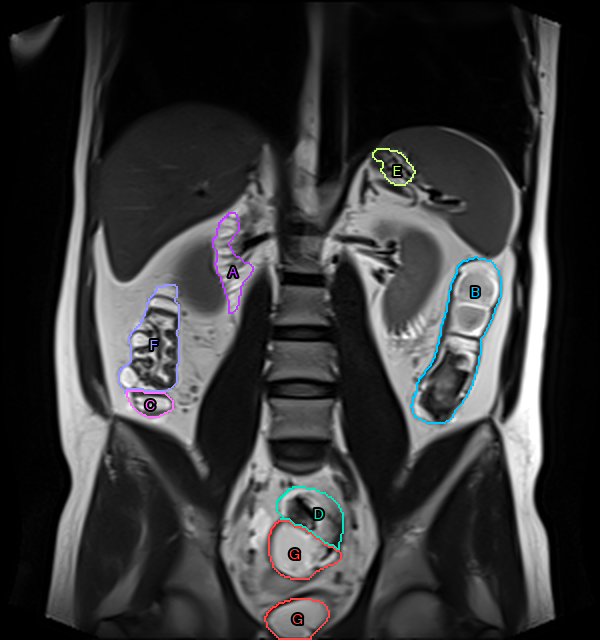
Magnetic resonance enterography at 3 T, coronal T2 HASTE, with lettered outlines.
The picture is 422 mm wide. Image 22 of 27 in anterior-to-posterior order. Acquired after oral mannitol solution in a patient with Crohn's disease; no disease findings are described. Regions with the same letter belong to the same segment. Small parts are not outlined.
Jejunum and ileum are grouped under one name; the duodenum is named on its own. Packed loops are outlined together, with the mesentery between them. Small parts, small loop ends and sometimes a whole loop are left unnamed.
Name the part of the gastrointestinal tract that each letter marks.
A: duodenum
B: descending colon
C: cecum
D: sigmoid colon
E: stomach
F: ascending colon
G: rectum